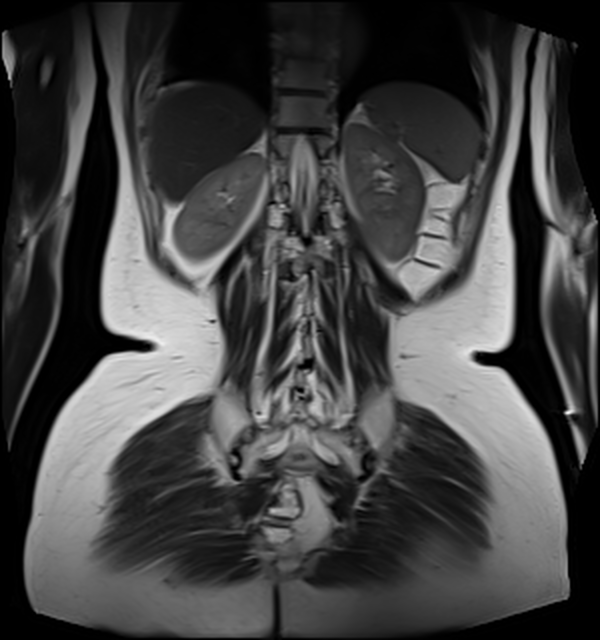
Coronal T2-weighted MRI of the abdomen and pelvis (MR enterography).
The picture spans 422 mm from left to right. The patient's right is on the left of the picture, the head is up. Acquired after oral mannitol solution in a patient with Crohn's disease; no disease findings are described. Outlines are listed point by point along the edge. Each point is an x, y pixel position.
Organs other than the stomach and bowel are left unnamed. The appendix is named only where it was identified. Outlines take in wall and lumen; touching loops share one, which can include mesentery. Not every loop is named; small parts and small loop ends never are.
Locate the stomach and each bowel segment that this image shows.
The descending colon occupies outline (428, 172) (437, 172) (452, 184) (465, 184) (465, 197) (453, 216) (455, 233) (447, 267) (421, 295) (412, 295) (400, 285) (396, 274) (416, 245) (418, 228) (426, 209).
The rectum lies at outline (288, 480) (297, 486) (303, 498) (303, 513) (289, 522) (293, 535) (287, 543) (270, 545) (260, 533) (260, 522) (264, 519) (264, 510) (274, 494).